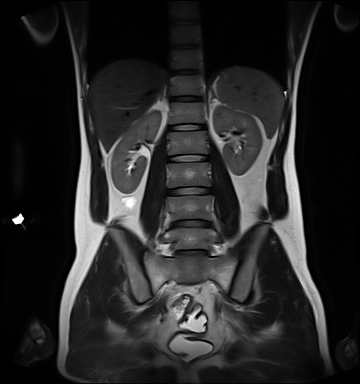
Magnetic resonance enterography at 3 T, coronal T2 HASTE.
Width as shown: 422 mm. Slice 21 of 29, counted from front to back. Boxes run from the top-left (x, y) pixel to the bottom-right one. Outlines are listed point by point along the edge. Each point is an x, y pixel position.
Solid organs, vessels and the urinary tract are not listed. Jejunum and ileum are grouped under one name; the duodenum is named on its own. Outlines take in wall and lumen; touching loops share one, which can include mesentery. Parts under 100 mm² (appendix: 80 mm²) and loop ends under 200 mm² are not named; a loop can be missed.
The small bowel is seen at box (172, 294) to (194, 318).
The sigmoid colon lies at outline 195,302 198,302 202,305 202,309 201,310 193,310 191,311 194,307 194,303.
The rectum occupies box (167, 310) to (214, 362).